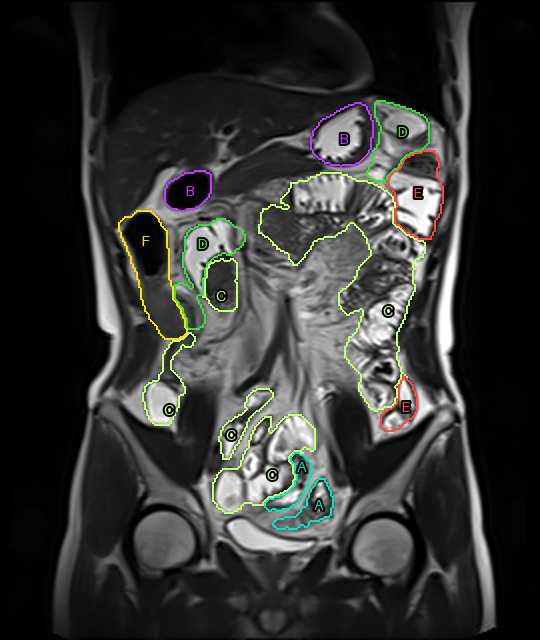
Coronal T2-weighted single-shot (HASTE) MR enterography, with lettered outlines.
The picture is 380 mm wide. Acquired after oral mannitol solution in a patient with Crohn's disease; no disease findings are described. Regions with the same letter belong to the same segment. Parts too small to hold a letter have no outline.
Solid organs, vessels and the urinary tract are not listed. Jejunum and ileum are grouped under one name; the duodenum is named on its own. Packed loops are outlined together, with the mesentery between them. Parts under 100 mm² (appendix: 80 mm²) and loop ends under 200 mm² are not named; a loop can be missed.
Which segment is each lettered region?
A: sigmoid colon
B: stomach
C: small intestine (jejunum and ileum)
D: transverse colon
E: descending colon
F: ascending colon